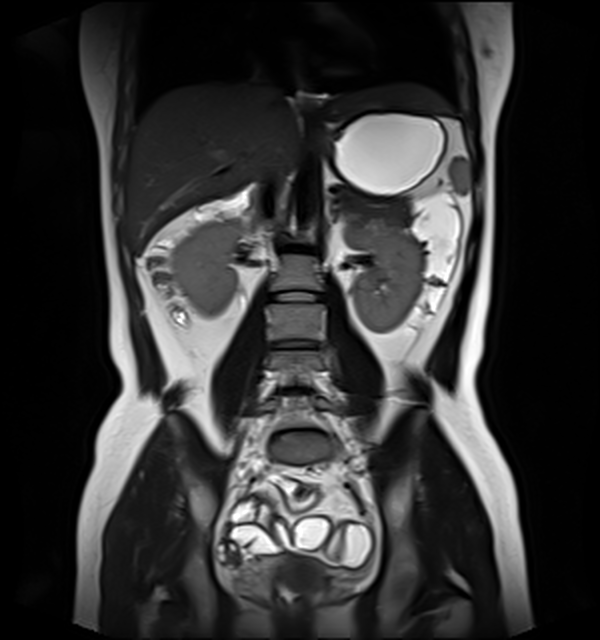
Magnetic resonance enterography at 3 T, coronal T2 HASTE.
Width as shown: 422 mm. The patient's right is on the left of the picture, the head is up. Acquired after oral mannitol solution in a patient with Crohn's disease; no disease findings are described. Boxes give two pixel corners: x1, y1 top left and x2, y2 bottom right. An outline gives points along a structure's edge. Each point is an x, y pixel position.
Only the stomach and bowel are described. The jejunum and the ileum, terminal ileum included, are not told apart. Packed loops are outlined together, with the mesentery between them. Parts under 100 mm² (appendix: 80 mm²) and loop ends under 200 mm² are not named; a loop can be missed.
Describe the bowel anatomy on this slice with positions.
Stomach: box x1=330 y1=110 x2=447 y2=197.
The duodenum is seen at box x1=194 y1=190 x2=251 y2=221.
Jejunum/ileum: box x1=226 y1=494 x2=295 y2=557.
The ascending colon lies at outline 158,238 171,240 167,265 171,270 175,297 183,304 191,320 187,331 176,331 168,323 164,304 154,291 144,267 148,250.
The descending colon lies at outline 436,190 449,190 461,210 463,231 459,257 437,313 423,326 417,341 408,345 404,326 422,287 424,265 422,248 410,233 412,202.
The sigmoid colon lies in 2 separate regions: box x1=270 y1=474 x2=321 y2=513; box x1=292 y1=514 x2=375 y2=569.
The rectum is seen at box x1=266 y1=570 x2=309 y2=617.